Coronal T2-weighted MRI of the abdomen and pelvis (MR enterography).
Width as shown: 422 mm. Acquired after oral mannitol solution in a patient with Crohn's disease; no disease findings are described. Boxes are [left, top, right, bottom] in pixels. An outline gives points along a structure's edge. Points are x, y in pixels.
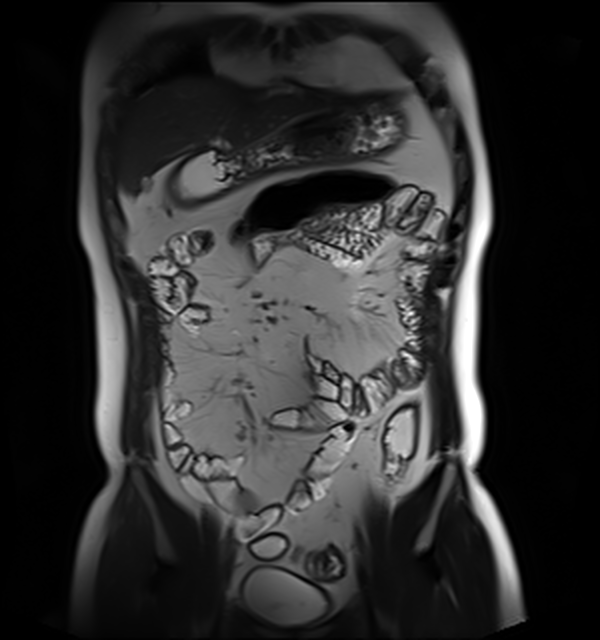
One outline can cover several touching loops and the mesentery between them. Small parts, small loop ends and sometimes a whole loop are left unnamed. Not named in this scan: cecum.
{"stomach": "outline 370,94 383,98 405,116 405,137 387,155 353,163 314,165 270,173 219,199 195,207 180,207 166,191 166,178 174,166 204,148 239,150 300,118 325,112 350,98", "small bowel": "box [146, 230, 213, 337]; outline 398,184 415,184 422,190 433,192 435,207 441,208 447,216 439,247 431,262 433,271 425,292 421,324 423,379 413,389 400,389 377,411 357,422 357,439 341,465 331,474 331,485 323,499 314,501 299,513 286,511 279,523 259,539 242,543 230,531 228,514 219,505 208,505 188,495 178,481 178,474 168,465 158,415 162,387 158,342 162,338 169,342 171,371 175,376 173,393 193,404 193,411 175,422 183,441 197,454 191,460 191,471 210,482 237,478 244,488 255,494 258,510 276,502 283,504 292,484 304,477 304,466 326,434 323,431 308,433 274,429 268,425 268,418 276,410 303,406 312,397 312,388 306,379 310,368 304,357 304,344 314,356 329,360 340,372 347,372 356,380 382,362 396,357 406,337 394,302 406,293 404,284 398,279 398,266 400,252 408,238 393,229 384,229 381,243 371,255 359,265 341,269 295,245 282,245 256,271 250,263 246,244 256,238 285,236 322,214 379,202", "transverse colon": "outline 334,168 381,172 391,176 397,185 379,201 322,213 277,237 256,237 243,245 230,243 232,224 244,215 246,206 264,186", "descending colon": "box [376, 400, 421, 443]", "sigmoid colon": "box [246, 532, 289, 561]; box [290, 542, 347, 583]; box [380, 438, 419, 481]"}